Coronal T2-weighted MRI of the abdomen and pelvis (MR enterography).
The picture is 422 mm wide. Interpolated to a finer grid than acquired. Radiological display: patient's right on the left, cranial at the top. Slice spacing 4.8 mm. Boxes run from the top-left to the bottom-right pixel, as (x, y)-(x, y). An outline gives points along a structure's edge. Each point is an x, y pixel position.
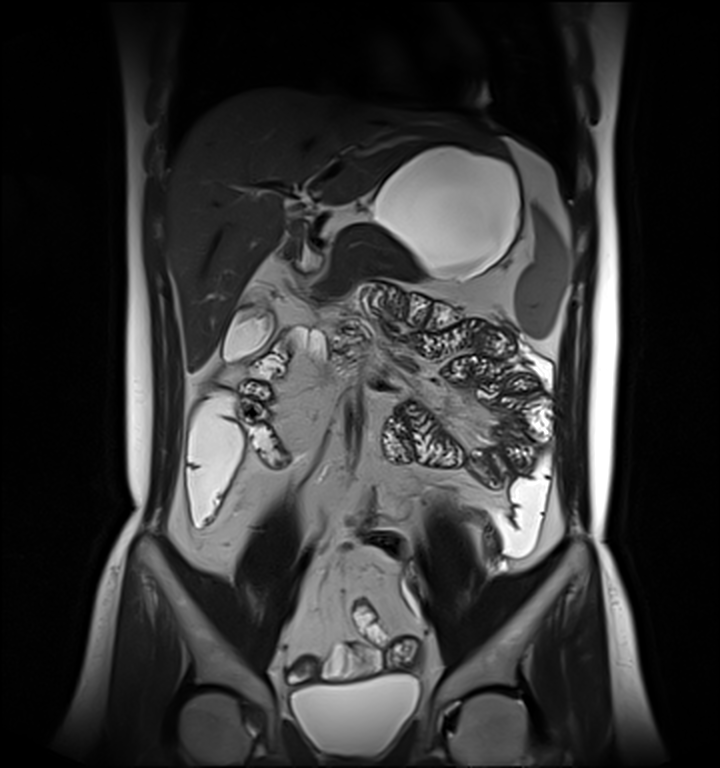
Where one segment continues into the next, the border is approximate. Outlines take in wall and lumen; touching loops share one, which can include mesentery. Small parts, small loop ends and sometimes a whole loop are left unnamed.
Stomach: box (366, 142)-(525, 281).
The duodenum occupies outline (296, 218) (305, 218) (311, 224) (311, 245) (325, 258) (323, 267) (313, 275) (300, 275) (294, 262) (282, 255) (282, 248) (294, 237) (290, 226).
The small intestine lies in 6 separate regions: outline (266, 350) (289, 364) (287, 375) (273, 384) (275, 403) (271, 408) (271, 425) (293, 456) (291, 463) (283, 469) (270, 469) (258, 459) (252, 446) (248, 445) (238, 415) (238, 388) (246, 375) (248, 362); outline (356, 598) (367, 598) (373, 604) (390, 642) (402, 634) (417, 636) (423, 646) (423, 663) (413, 673) (380, 671) (371, 677) (341, 683) (328, 683) (321, 677) (295, 685) (284, 683) (282, 670) (294, 656) (315, 654) (323, 660) (334, 642) (342, 638) (362, 639) (350, 619) (350, 606); outline (364, 280) (393, 282) (408, 292) (423, 292) (459, 306) (468, 316) (501, 318) (517, 328) (517, 353) (537, 376) (545, 393) (553, 398) (555, 408) (553, 437) (525, 473) (514, 475) (499, 491) (490, 491) (463, 467) (396, 465) (382, 455) (382, 426) (404, 400) (417, 400) (429, 408) (466, 450) (480, 445) (480, 436) (488, 431) (494, 416) (471, 395) (446, 383) (438, 373) (442, 364) (420, 357) (400, 328) (388, 323) (392, 314) (379, 307) (377, 313) (381, 317) (371, 322) (371, 337) (361, 346) (357, 371) (344, 377) (328, 361) (330, 346) (326, 334) (331, 336) (360, 313) (354, 307) (354, 288); box (360, 528)-(405, 559); outline (408, 558) (413, 560) (413, 567) (417, 570) (415, 595) (423, 608) (419, 621) (404, 605) (398, 591) (398, 580); outline (460, 508) (483, 510) (497, 524) (501, 534) (499, 555) (505, 558) (505, 569) (501, 573) (493, 577) (486, 575) (484, 526) (462, 517) (458, 513).
Ascending colon: outline (250, 302) (263, 304) (275, 314) (275, 333) (263, 349) (247, 358) (245, 375) (237, 388) (237, 415) (247, 438) (247, 451) (215, 519) (205, 529) (194, 529) (188, 523) (190, 512) (182, 479) (186, 416) (202, 382) (222, 363) (220, 338) (226, 320) (238, 306).
The transverse colon occupies box (286, 324)-(329, 361).
The descending colon lies in 2 separate regions: outline (546, 448) (553, 454) (553, 481) (549, 507) (543, 525) (538, 527) (516, 519) (508, 511) (506, 488) (514, 476) (525, 474); outline (520, 338) (553, 362) (555, 397) (546, 393) (538, 376) (530, 371) (528, 362) (520, 357).
Sigmoid colon: outline (490, 510) (509, 512) (516, 520) (541, 528) (537, 547) (523, 559) (506, 559) (502, 555) (502, 534) (498, 524) (488, 515).